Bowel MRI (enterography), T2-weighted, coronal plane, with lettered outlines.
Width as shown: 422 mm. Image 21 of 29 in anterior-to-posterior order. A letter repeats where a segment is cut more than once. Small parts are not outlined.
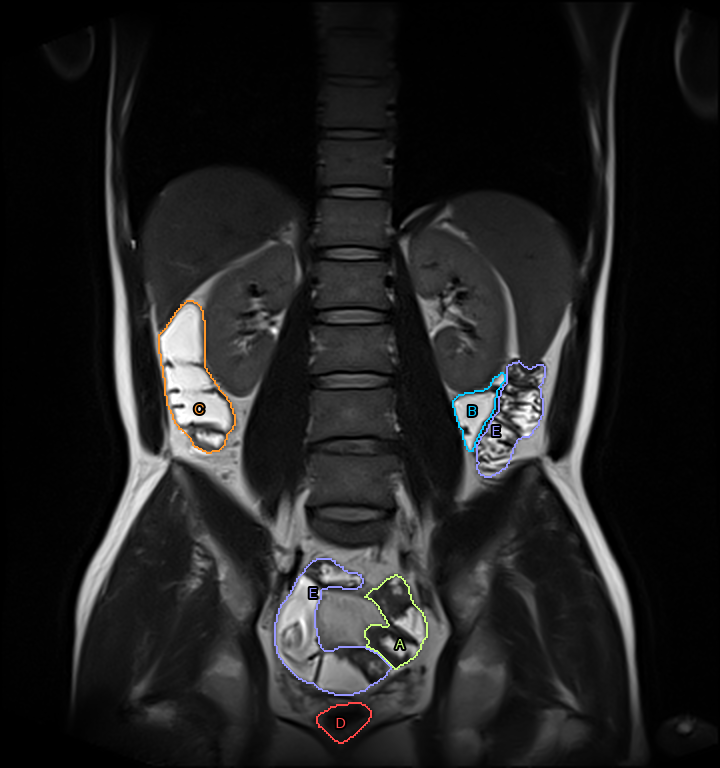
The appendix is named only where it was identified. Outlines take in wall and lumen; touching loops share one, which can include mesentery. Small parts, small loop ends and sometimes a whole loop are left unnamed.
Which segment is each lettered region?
A: sigmoid colon
B: descending colon
C: ascending colon
D: rectum
E: small intestine